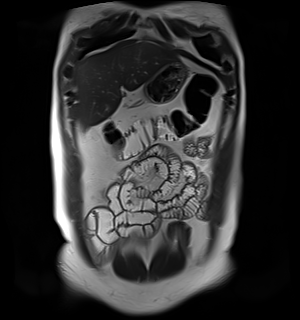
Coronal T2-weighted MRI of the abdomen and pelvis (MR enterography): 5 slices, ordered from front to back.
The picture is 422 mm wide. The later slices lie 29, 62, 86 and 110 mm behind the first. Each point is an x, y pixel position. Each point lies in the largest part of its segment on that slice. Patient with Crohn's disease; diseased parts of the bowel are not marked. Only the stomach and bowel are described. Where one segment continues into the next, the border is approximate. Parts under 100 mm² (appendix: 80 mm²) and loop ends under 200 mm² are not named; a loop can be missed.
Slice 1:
Stomach (165, 86), small bowel (101, 235), transverse colon (197, 96), sigmoid colon (174, 226).
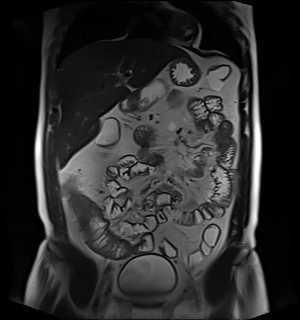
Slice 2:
Stomach (184, 72), duodenum (124, 105), small bowel (223, 180), cecum (70, 184), ascending colon (109, 134), transverse colon (216, 76), sigmoid colon (210, 236).
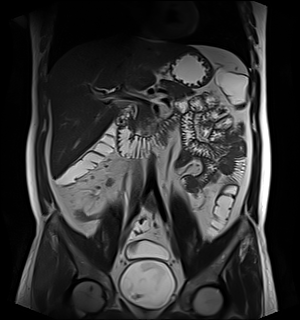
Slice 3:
Stomach (192, 69), duodenum (130, 145), small bowel (181, 105), appendix (96, 216), cecum (61, 181), ascending colon (89, 161), descending colon (234, 86), sigmoid colon (144, 248).
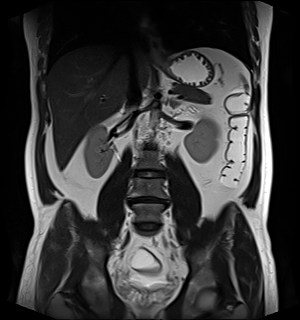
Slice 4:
Stomach (191, 68), small bowel (191, 110), descending colon (237, 104), rectum (144, 262).
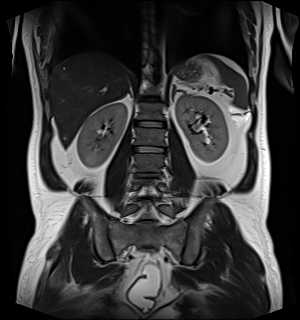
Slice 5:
Stomach (191, 72), descending colon (239, 116), rectum (142, 294).
Course from stomach to rectum: stomach (slices 1, 2, 3, 4 and 5); duodenum (slices 2 and 3); small bowel (slices 1, 2, 3 and 4); appendix (slice 3); cecum (slices 2 and 3); ascending colon (slices 2 and 3); transverse colon (slices 1 and 2); descending colon (slices 3, 4 and 5); sigmoid colon (slices 1, 2 and 3); rectum (slices 4 and 5).